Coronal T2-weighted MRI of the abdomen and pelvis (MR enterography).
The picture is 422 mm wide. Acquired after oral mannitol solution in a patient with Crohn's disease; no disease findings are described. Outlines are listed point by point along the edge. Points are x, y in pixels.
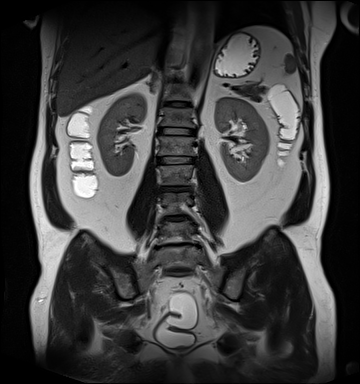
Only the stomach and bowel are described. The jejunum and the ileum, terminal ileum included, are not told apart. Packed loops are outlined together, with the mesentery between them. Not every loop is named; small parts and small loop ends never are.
{"stomach": "outline (237, 31) (244, 31) (258, 40) (259, 58) (257, 64) (250, 74) (242, 77) (217, 77) (213, 72) (215, 58) (226, 41)", "ascending colon": "outline (86, 105) (92, 106) (94, 110) (88, 119) (88, 123) (91, 132) (92, 155) (95, 161) (93, 172) (98, 178) (98, 187) (94, 196) (89, 199) (81, 199) (72, 195) (69, 189) (68, 181) (72, 175) (72, 171) (69, 167) (69, 140) (71, 138) (66, 134) (65, 127) (68, 118) (73, 112)", "descending colon": "outline (275, 83) (287, 85) (291, 94) (296, 98) (300, 110) (299, 132) (295, 145) (286, 160) (284, 170) (280, 170) (276, 165) (279, 126) (264, 95) (270, 86)", "sigmoid colon": "outline (176, 290) (184, 290) (191, 293) (197, 299) (197, 307) (181, 311) (178, 314) (171, 312) (168, 309) (168, 301) (171, 293)", "rectum": "outline (197, 308) (198, 322) (192, 329) (196, 340) (189, 348) (173, 350) (162, 345) (154, 338) (153, 330) (162, 317) (170, 312) (178, 315) (181, 312) (191, 311)"}